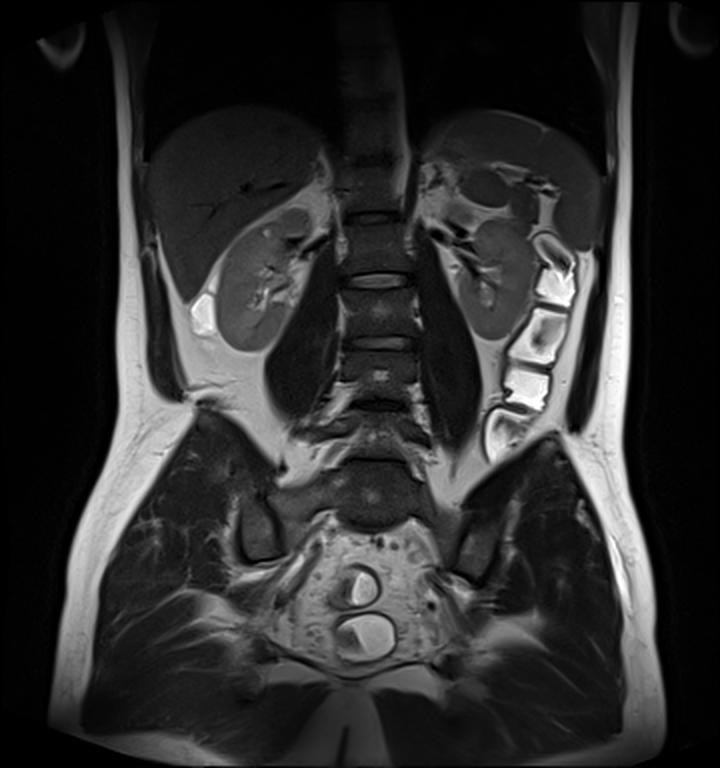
Magnetic resonance enterography at 3 T, coronal T2 HASTE.
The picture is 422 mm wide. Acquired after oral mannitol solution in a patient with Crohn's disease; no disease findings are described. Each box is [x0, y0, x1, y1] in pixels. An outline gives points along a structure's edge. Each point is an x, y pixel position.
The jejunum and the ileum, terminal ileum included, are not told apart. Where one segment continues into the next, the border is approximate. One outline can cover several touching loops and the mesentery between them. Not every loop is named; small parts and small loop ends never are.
The slice passes through the ascending colon on the patient's right, the descending colon on the patient's left, the sigmoid colon and the rectum.
The ascending colon is seen at box [188, 274, 217, 347].
Descending colon: outline 538,230 557,234 577,254 579,291 565,343 551,372 553,383 545,409 515,447 488,463 480,449 482,418 502,395 498,383 502,350 534,303 534,280 540,262 530,238.
The sigmoid colon occupies outline 350,564 365,564 369,567 362,567 363,573 353,581 340,583 342,568.
The rectum is seen at box [326, 568, 399, 665].